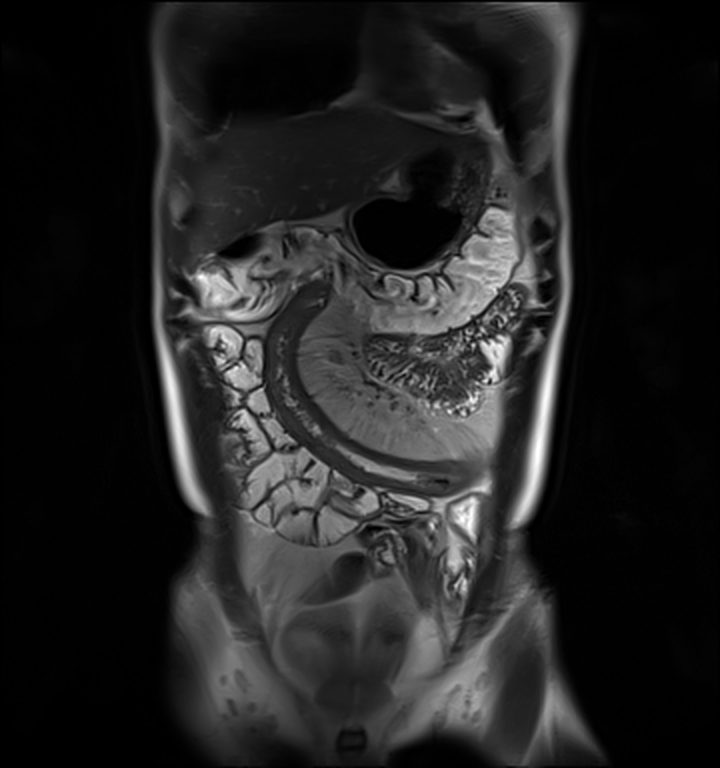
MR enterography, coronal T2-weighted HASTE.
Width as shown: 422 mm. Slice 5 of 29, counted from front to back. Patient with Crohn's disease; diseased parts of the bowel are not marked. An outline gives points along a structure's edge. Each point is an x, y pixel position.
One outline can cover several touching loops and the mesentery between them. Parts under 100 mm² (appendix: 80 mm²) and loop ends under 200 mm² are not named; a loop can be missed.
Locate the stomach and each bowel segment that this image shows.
Stomach: outline 470,138 487,144 493,164 485,203 471,229 425,269 382,269 364,257 352,243 344,223 346,212 378,194 401,194 404,188 400,166 410,156 438,144.
The small intestine appears in 2 parts: outline 312,280 327,282 331,295 299,338 297,369 305,389 329,419 354,440 390,456 443,460 475,454 487,466 487,475 475,485 436,499 435,515 403,526 397,534 403,545 395,552 395,563 379,577 370,575 349,595 329,601 314,601 310,596 330,575 342,554 363,552 364,548 353,535 327,547 292,543 258,525 236,505 238,480 228,473 224,461 222,402 202,345 202,326 206,322 227,322 246,334 265,334 266,322 302,284; outline 508,284 523,284 529,290 511,373 501,383 483,390 479,409 467,419 454,421 445,415 430,415 409,393 394,393 364,379 362,344 370,332 408,338 443,336 479,318.
The transverse colon lies at outline 500,176 509,176 513,182 523,261 491,305 463,327 437,337 378,333 369,323 352,315 352,306 338,297 338,290 325,277 314,277 290,291 281,309 263,323 236,325 208,319 190,303 194,268 202,260 215,258 244,234 265,234 292,226 315,226 326,234 339,228 343,232 341,243 372,270 400,276 433,274 472,231.
The descending colon appears in 2 parts: outline 468,494 479,494 485,500 477,545 470,545 446,517 448,504; outline 470,556 477,564 473,599 467,613 456,617 448,595 448,580 452,572 455,574 464,567.
Sigmoid colon: outline 430,518 439,518 441,522 445,565 451,572 447,595 455,617 440,617 431,609 422,609 398,563 400,550 406,547 404,526.